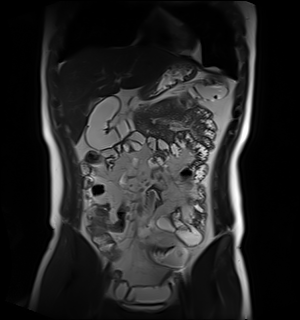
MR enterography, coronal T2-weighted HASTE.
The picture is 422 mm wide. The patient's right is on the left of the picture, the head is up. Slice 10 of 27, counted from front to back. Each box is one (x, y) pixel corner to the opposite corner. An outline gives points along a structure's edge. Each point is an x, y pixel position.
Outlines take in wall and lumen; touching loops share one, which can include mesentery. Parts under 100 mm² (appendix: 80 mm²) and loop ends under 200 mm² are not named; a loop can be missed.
The slice passes through the stomach, the small intestine on both sides of the midline, the transverse colon on both sides of the midline and the sigmoid colon.
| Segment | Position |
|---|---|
| stomach | outline 184,57 191,58 197,64 197,73 192,79 178,83 152,99 143,100 138,96 139,89 154,81 173,62 |
| small intestine | outline 187,92 192,100 194,100 200,106 208,109 212,113 212,119 217,127 216,135 213,141 214,147 209,152 206,161 208,171 201,181 205,188 206,219 204,231 203,233 201,232 199,236 200,240 193,246 188,246 180,241 174,233 160,229 155,224 157,218 160,216 167,216 177,207 180,207 184,221 193,211 193,206 189,200 197,197 197,186 192,183 191,176 184,179 180,175 180,172 194,160 195,156 188,148 184,147 178,156 170,154 162,166 151,168 147,164 147,160 153,153 145,143 138,151 122,152 114,162 111,170 107,169 103,158 98,164 93,165 95,168 93,183 102,184 104,186 104,192 93,196 92,200 97,204 108,203 110,205 107,222 113,224 118,220 117,210 122,203 124,203 129,208 124,217 123,230 121,232 107,231 114,240 116,248 120,251 119,258 111,261 92,242 91,237 86,230 86,227 91,222 87,216 94,216 95,213 94,209 88,205 88,202 85,199 79,164 88,151 93,150 99,153 102,150 111,148 122,142 131,133 134,132 136,124 133,118 134,112 139,105 142,104 150,106 168,97 180,98, not counting the area inside outline 172,122 177,122 184,128 178,130 173,130 171,128; outline 115,270 121,271 122,273 120,278 127,281 130,286 158,285 162,280 167,279 172,274 177,274 178,279 172,288 170,296 165,301 156,303 130,303 125,300 118,299 114,295 113,273 |
| transverse colon | box (84, 95) to (135, 150); box (188, 75) to (228, 101) |
| sigmoid colon | box (141, 185) to (161, 219); box (146, 245) to (189, 270) |